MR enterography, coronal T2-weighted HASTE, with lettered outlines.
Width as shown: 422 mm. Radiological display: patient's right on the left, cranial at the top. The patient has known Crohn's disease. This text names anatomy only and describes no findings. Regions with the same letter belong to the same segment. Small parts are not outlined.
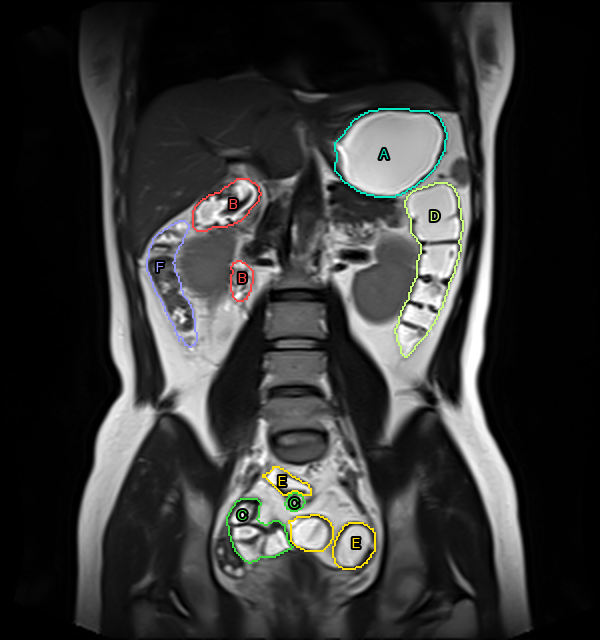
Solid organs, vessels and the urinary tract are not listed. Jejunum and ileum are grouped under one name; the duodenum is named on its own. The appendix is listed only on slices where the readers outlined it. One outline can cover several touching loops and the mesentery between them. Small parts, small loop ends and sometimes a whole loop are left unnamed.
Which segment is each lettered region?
A: stomach
B: duodenum
C: small intestine (jejunum and ileum)
D: descending colon
E: sigmoid colon
F: ascending colon